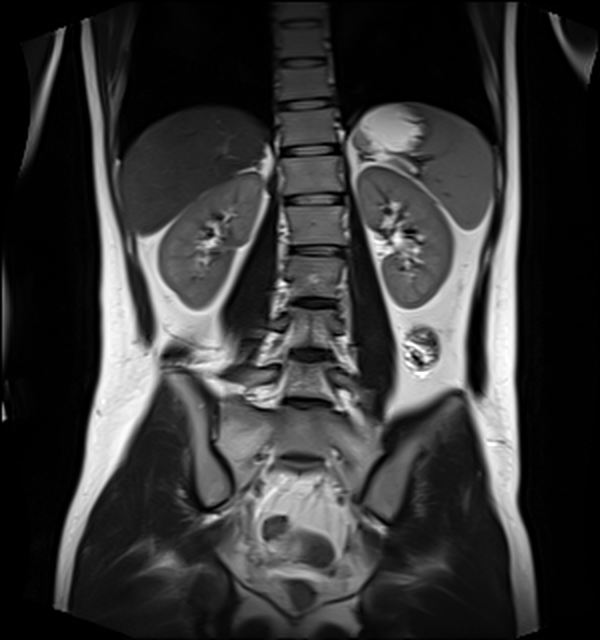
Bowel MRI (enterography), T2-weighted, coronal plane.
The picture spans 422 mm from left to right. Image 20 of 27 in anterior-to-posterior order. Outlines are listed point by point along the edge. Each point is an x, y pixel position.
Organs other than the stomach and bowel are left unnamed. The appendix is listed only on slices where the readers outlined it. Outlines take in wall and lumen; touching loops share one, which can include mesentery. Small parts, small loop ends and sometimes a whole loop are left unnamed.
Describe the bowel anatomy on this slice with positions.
The slice passes through the stomach on the patient's left, the small intestine on the patient's left, the sigmoid colon and the rectum.
The stomach occupies outline (384, 100) (407, 102) (425, 116) (427, 135) (415, 151) (407, 155) (380, 155) (352, 147) (356, 122).
The small intestine occupies outline (410, 326) (427, 326) (441, 340) (437, 365) (427, 377) (412, 375) (404, 363) (402, 340).
The sigmoid colon appears in 2 parts: outline (268, 514) (287, 514) (291, 522) (287, 533) (277, 541) (264, 539) (262, 526); outline (298, 530) (315, 532) (325, 538) (317, 557) (309, 565) (294, 563) (284, 551) (284, 540).
The rectum occupies outline (294, 574) (315, 582) (315, 587) (319, 590) (315, 605) (301, 619) (292, 613) (288, 605) (286, 586) (278, 579).